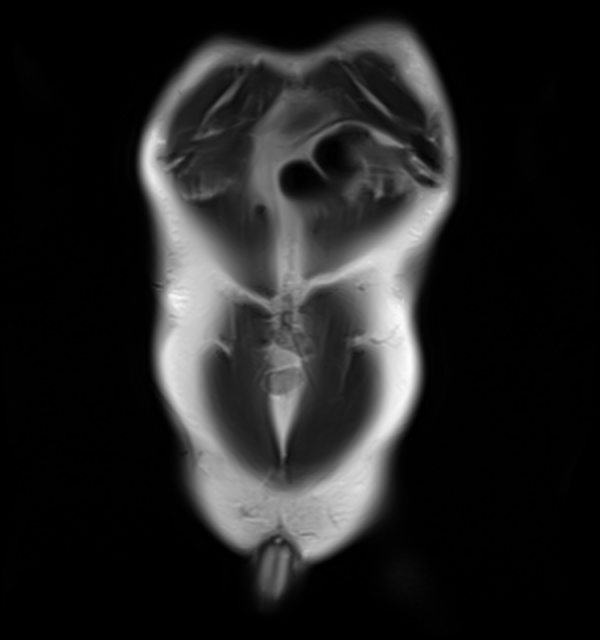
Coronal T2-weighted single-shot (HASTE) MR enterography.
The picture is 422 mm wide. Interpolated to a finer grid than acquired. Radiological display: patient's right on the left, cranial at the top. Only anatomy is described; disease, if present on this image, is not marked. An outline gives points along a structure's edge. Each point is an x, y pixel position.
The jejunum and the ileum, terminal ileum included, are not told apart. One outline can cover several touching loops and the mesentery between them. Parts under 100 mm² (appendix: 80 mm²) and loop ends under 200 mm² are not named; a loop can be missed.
The slice passes through the small bowel and the transverse colon on both sides of the midline.
The small bowel is seen at outline 292,368 301,372 301,379 293,387 283,393 268,391 264,387 264,378 270,372 283,372.
The transverse colon appears in 2 parts: outline 246,132 253,140 249,169 243,177 232,179 220,167 220,156 224,146 232,138; outline 350,122 361,124 367,130 365,141 357,148 359,161 355,175 315,199 288,199 280,189 280,168 290,160 313,156 318,138.